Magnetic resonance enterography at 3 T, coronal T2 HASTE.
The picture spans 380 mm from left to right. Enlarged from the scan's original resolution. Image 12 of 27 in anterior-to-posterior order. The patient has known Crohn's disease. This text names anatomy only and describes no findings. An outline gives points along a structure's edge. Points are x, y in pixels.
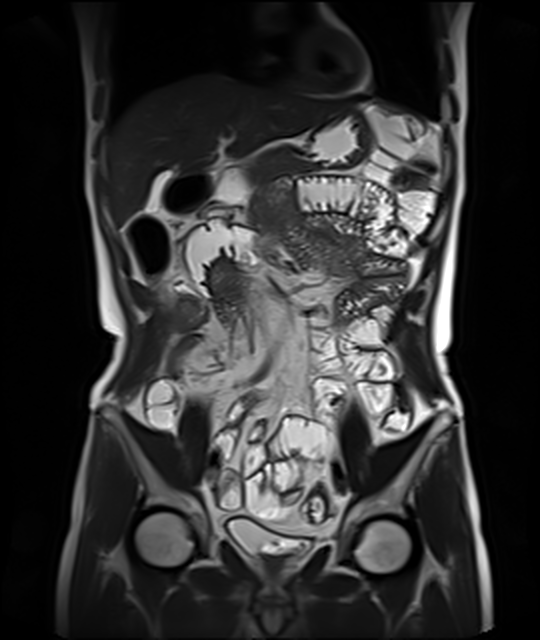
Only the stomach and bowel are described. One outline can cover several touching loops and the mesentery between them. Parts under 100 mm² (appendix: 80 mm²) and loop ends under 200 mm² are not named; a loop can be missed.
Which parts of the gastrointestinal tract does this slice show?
The slice passes through the stomach on both sides of the midline, the small intestine on both sides of the midline, the ascending colon to the right of the midline, the transverse colon on both sides of the midline, the descending colon to the left of the midline and the sigmoid colon.
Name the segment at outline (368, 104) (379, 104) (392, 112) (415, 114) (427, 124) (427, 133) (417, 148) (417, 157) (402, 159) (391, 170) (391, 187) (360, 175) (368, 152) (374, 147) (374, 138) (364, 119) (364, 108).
Transverse colon.
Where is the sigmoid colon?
Outline (316, 482) (321, 482) (327, 488) (335, 509) (327, 521) (310, 525) (302, 517) (299, 503) (295, 507) (282, 505) (278, 496) (286, 488) (296, 484) (303, 484) (309, 492).
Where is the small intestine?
Outline (198, 332) (205, 334) (205, 343) (188, 345) (179, 354) (185, 401) (179, 406) (177, 423) (171, 431) (154, 429) (144, 417) (144, 390) (152, 380) (164, 375) (164, 360) (170, 348) (184, 334); outline (220, 260) (233, 262) (247, 278) (241, 321) (233, 327) (224, 327) (212, 311) (208, 274); outline (308, 174) (353, 176) (385, 186) (395, 200) (395, 221) (415, 244) (415, 251) (409, 258) (409, 289) (401, 298) (399, 311) (389, 330) (387, 349) (393, 354) (399, 370) (389, 405) (377, 415) (368, 413) (354, 389) (354, 378) (346, 373) (343, 379) (349, 387) (345, 401) (329, 424) (335, 436) (335, 449) (325, 459) (308, 461) (303, 466) (303, 483) (286, 487) (277, 496) (282, 506) (289, 507) (283, 517) (270, 521) (258, 519) (245, 509) (224, 511) (216, 505) (214, 482) (222, 462) (212, 447) (212, 438) (226, 423) (226, 412) (232, 402) (248, 392) (257, 401) (241, 422) (241, 435) (231, 459) (225, 464) (230, 468) (240, 465) (248, 447) (246, 436) (256, 420) (267, 420) (265, 437) (269, 438) (284, 414) (314, 417) (310, 382) (316, 375) (316, 362) (308, 349) (310, 326) (306, 312) (314, 306) (329, 308) (334, 296) (346, 285) (346, 280) (321, 269) (294, 271) (266, 263) (260, 257) (258, 240) (260, 236) (269, 238) (274, 232) (252, 223) (250, 219) (250, 206) (260, 186) (278, 176) (295, 178).
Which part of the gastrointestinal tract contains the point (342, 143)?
Stomach.
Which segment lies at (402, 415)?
Descending colon.
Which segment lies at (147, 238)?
Ascending colon.